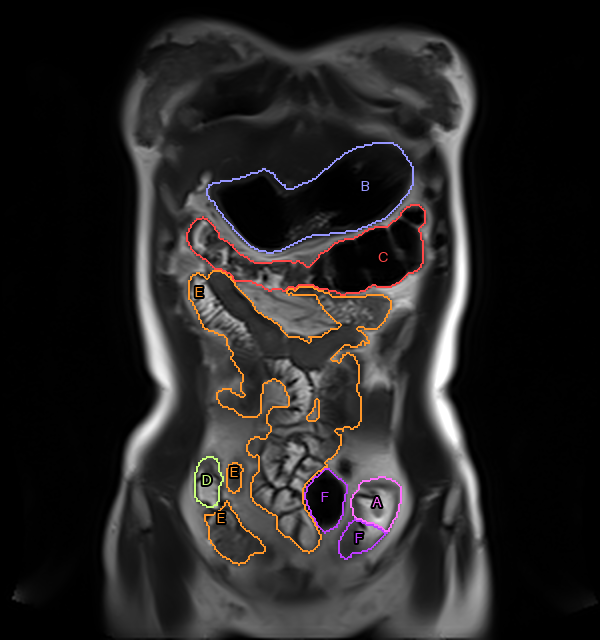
Coronal T2-weighted single-shot (HASTE) MR enterography, with regions outlined and lettered.
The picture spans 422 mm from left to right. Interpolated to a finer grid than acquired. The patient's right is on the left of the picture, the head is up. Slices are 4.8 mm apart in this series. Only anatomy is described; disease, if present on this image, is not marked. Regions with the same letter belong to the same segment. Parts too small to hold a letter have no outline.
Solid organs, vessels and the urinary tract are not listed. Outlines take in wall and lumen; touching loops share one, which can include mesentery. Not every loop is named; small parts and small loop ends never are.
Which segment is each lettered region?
A: descending colon
B: stomach
C: transverse colon
D: cecum
E: small intestine
F: sigmoid colon